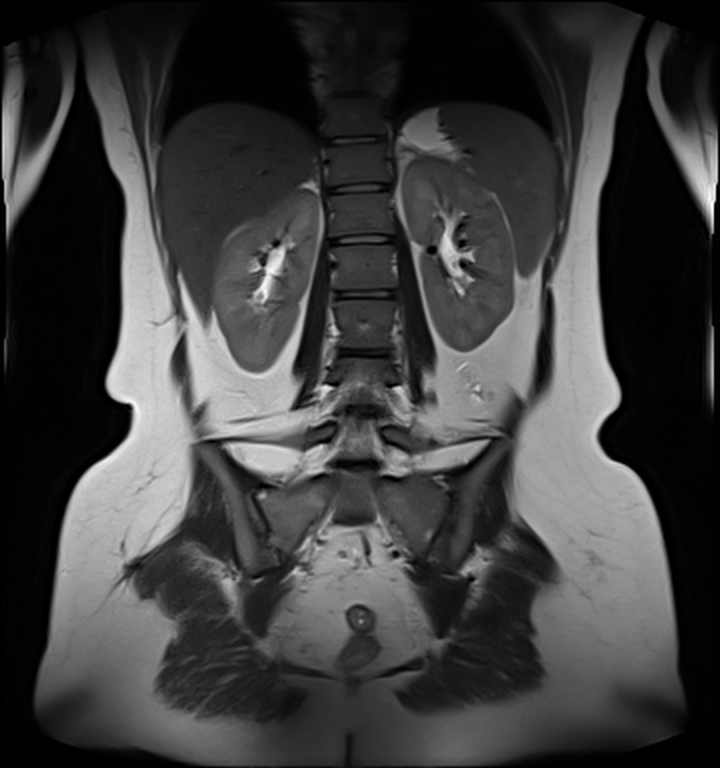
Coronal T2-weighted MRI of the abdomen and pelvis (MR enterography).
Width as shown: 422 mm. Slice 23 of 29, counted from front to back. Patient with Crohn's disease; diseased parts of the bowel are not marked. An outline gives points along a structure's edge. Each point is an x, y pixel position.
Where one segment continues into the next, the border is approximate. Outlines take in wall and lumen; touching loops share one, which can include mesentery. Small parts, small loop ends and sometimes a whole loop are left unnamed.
The stomach lies at outline (428, 108) (439, 110) (437, 131) (445, 132) (445, 139) (452, 146) (461, 144) (465, 148) (461, 157) (450, 159) (426, 155) (413, 147) (402, 147) (396, 141) (402, 126).
The rectum occupies outline (354, 604) (367, 606) (375, 616) (373, 627) (363, 635) (373, 638) (381, 646) (381, 651) (369, 663) (342, 671) (336, 665) (336, 658) (354, 633) (344, 621) (344, 612).